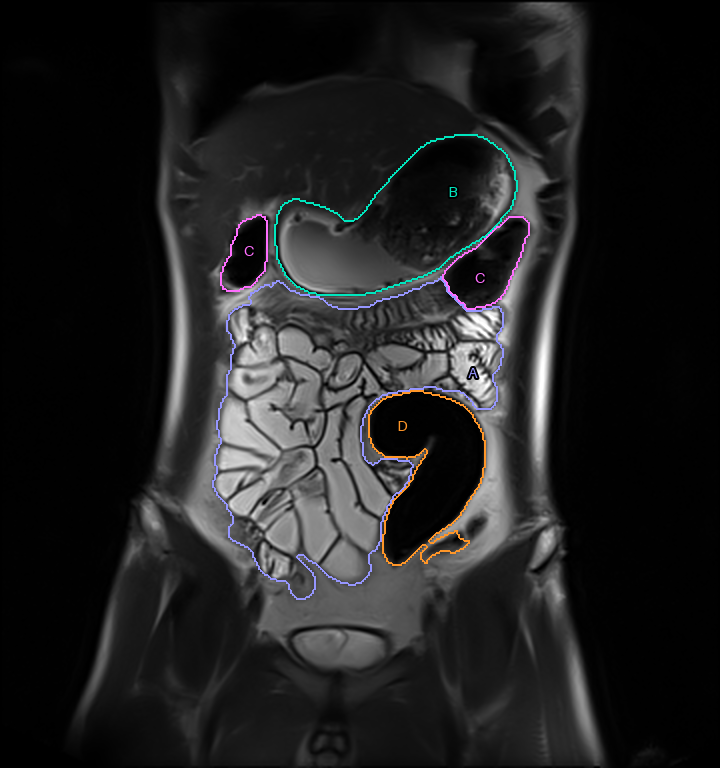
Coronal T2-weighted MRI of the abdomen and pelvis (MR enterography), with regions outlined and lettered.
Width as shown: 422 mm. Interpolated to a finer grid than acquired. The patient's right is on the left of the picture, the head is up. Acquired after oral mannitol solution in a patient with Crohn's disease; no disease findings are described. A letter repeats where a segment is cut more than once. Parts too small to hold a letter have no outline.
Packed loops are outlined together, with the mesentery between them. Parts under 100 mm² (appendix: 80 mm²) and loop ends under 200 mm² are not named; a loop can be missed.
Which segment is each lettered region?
A: small intestine
B: stomach
C: transverse colon
D: sigmoid colon